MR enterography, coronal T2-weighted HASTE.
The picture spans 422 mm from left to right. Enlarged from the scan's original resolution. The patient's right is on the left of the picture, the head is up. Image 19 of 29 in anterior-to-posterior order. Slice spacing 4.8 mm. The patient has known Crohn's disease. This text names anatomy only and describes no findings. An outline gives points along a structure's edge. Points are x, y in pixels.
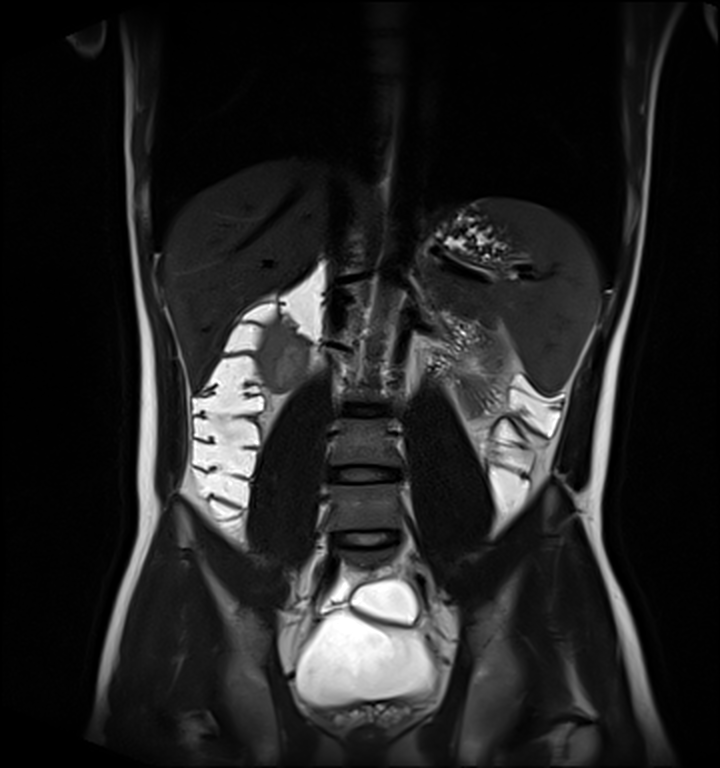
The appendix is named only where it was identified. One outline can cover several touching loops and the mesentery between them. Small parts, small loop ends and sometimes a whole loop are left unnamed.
This slice shows the stomach on the left side, the duodenum on the right side, the small intestine (jejunum and ileum), the ascending colon on the right side, the descending colon on the left side, the sigmoid colon and the rectum.
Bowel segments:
- Stomach: outline 468,202 483,204 505,230 513,253 503,265 493,269 472,265 446,251 436,239 438,224
- Duodenum: outline 322,256 329,260 325,329 321,341 312,343 300,337 289,323 276,315 274,300
- Small intestine (jejunum and ileum): outline 340,576 351,582 345,603 327,613 320,613 320,600; outline 448,314 481,320 489,330 491,347 485,355 464,357 449,371 434,371 428,360 446,337 444,318; outline 490,382 501,386 503,403 493,413 482,415 476,411 476,396
- Ascending colon: outline 268,300 273,302 275,319 265,326 261,347 255,354 267,405 259,416 263,439 251,478 249,503 243,513 214,517 190,473 190,394 197,392 208,377 238,318 248,308
- Descending colon: outline 514,374 523,374 533,389 544,396 561,392 565,403 555,435 535,452 525,503 517,511 502,511 486,477 478,446 486,439 488,426 508,411 508,386
- Sigmoid colon: outline 388,574 403,576 415,588 423,610 417,627 386,627 350,611 346,600 358,582
- Rectum: outline 362,724 373,724 383,730 383,743 369,755 354,751 348,743 348,734